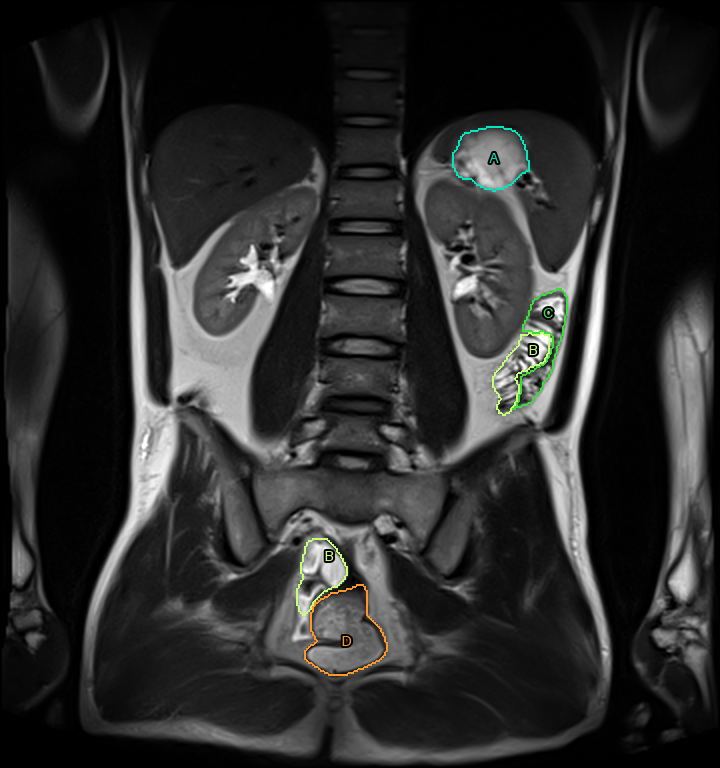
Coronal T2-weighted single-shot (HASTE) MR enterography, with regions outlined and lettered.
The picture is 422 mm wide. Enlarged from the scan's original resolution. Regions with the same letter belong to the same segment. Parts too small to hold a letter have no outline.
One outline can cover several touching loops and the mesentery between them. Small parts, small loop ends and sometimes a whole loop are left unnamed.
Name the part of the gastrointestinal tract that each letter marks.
A: stomach
B: small intestine
C: descending colon
D: rectum